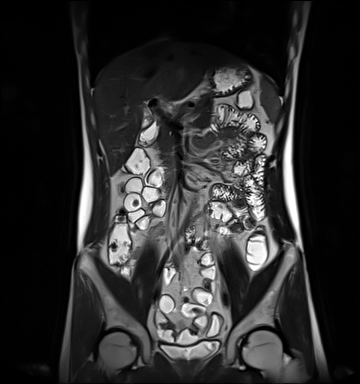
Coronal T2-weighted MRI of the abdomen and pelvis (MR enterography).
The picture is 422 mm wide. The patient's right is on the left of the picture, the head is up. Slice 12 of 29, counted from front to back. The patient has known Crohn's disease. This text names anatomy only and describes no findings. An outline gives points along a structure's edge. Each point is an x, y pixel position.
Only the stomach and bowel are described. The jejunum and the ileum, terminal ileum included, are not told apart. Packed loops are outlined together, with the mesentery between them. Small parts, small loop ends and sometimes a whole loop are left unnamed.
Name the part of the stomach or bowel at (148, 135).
Duodenum.
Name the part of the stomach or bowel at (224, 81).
Stomach.
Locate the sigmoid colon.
Outline 213,311 219,313 223,317 223,323 217,336 207,337 205,334 211,327 211,312; outline 247,239 247,242 255,248 265,248 268,246 268,257 257,270 252,270 245,258.
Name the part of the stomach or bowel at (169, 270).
Jejunum/ileum.
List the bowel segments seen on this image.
This slice shows the stomach on the left side, the duodenum on the right side, the jejunum/ileum on both sides, the cecum on the right side, the ascending colon on the right side, the transverse colon on the left side, the descending colon on the left side and the sigmoid colon on the left side.